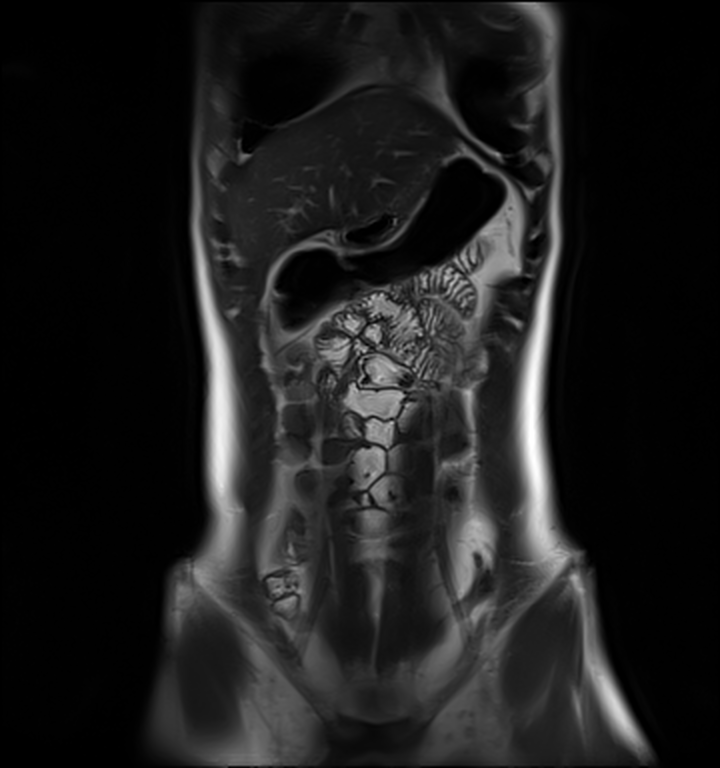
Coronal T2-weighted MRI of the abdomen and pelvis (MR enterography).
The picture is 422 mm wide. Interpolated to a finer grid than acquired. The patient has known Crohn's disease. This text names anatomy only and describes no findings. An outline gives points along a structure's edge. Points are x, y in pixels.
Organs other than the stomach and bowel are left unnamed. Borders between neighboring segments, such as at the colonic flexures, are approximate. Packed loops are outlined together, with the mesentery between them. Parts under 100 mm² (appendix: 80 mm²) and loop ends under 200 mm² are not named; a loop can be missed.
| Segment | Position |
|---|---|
| stomach | outline 406,206 409,207 401,227 383,243 369,247 348,247 340,243 340,236 346,230 384,212 |
| small intestine | outline 292,512 303,516 305,535 311,546 309,557 291,568 299,584 301,609 307,618 305,625 278,615 262,587 262,578 266,574 284,567 278,546; outline 476,240 485,240 491,253 469,276 477,288 477,307 471,317 457,318 463,328 457,340 459,365 445,382 448,390 459,394 467,447 457,455 442,457 438,453 437,433 416,443 413,451 425,450 429,465 418,463 415,453 411,456 401,472 401,499 391,512 385,533 377,539 360,539 352,531 348,516 336,505 344,495 344,464 326,465 320,459 322,428 316,427 307,438 311,446 307,459 294,459 284,447 282,410 288,403 284,393 288,368 280,359 282,348 290,342 303,342 313,352 312,342 318,330 356,296 366,290 405,286 420,272 455,260 |
| transverse colon | outline 458,156 475,160 507,186 507,199 501,209 469,243 439,265 424,267 395,283 362,289 299,331 290,333 274,323 270,315 272,278 292,252 327,248 340,256 351,256 389,246 424,205 438,172 |
| sigmoid colon | outline 474,552 481,552 493,585 491,591 469,611 454,617 452,608 460,596 468,593 476,579 |